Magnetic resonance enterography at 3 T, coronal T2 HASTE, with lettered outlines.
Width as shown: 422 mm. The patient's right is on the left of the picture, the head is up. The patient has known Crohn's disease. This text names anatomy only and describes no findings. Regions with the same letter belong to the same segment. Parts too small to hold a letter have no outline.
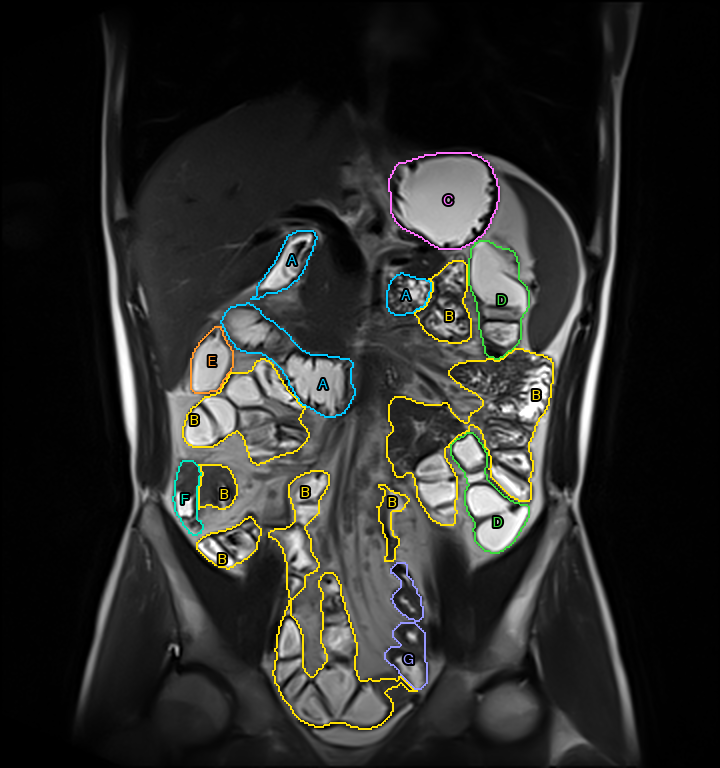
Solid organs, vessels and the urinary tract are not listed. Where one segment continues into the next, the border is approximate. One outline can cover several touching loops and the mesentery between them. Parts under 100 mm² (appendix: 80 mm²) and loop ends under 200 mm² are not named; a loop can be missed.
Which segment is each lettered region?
A: duodenum
B: small bowel
C: stomach
D: descending colon
E: transverse colon
F: cecum
G: sigmoid colon